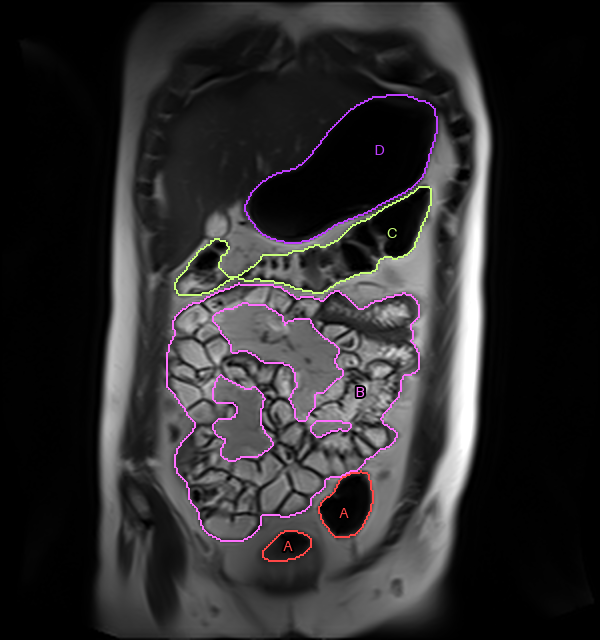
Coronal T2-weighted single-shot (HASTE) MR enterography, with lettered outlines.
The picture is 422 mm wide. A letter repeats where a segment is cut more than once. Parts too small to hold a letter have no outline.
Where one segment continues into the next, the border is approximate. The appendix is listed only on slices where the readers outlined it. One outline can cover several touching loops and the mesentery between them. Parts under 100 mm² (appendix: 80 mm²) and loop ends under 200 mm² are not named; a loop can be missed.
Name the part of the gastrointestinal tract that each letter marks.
A: sigmoid colon
B: small bowel
C: transverse colon
D: stomach